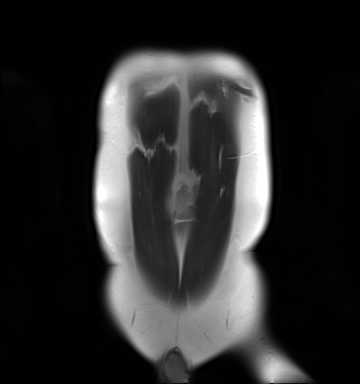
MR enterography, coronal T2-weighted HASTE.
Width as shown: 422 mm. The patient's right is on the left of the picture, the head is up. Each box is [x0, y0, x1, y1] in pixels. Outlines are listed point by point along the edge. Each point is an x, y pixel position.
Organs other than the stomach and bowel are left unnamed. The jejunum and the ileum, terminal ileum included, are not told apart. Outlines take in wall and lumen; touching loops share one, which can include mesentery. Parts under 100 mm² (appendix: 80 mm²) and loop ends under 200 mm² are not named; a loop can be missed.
None of the segments from stomach to rectum is seen here.